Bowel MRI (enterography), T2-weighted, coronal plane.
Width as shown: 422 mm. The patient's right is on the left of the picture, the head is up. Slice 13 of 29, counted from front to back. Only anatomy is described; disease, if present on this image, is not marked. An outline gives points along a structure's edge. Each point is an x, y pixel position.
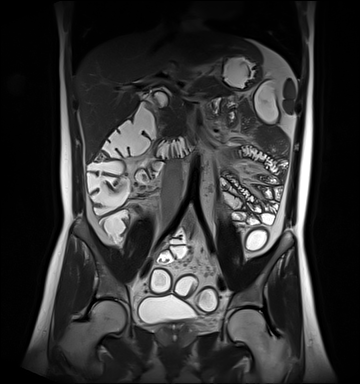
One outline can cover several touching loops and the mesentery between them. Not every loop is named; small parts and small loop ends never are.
Seen on this image: the stomach to the left of the midline, the duodenum on both sides of the midline, the small bowel on both sides of the midline, the cecum to the right of the midline, the ascending colon to the right of the midline, the transverse colon to the right of the midline, the descending colon to the left of the midline and the sigmoid colon on both sides of the midline.
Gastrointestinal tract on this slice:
- Stomach: outline 256,51 262,56 261,79 245,90 237,90 227,86 222,81 220,74 223,59 231,54 249,54
- Duodenum: outline 154,90 163,90 168,94 169,101 165,107 158,109 154,98 150,95; outline 181,134 192,134 195,140 195,148 187,156 164,162 152,154 153,145 157,140 173,138; outline 217,97 222,98 218,108 218,115 215,119 208,120 204,115 205,107 210,101
- Small bowel: outline 155,159 162,161 164,166 153,182 154,187 146,192 138,194 134,187 134,171 140,162; outline 179,227 183,228 187,238 187,243 191,248 191,255 189,259 176,260 168,264 156,263 155,260 157,255 167,246 168,239; outline 230,95 233,95 237,99 245,99 261,123 280,127 289,139 286,178 279,209 271,225 262,224 248,227 236,225 230,217 231,210 224,202 218,188 217,181 220,171 228,169 238,177 243,186 248,188 256,196 260,197 260,193 254,188 253,185 258,182 257,174 267,172 260,163 249,159 234,159 227,152 227,148 232,144 234,138 239,137 248,142 252,140 249,136 240,132 238,125 232,129 229,128 220,117 222,97
- Cecum: outline 123,208 128,210 129,221 123,234 122,240 118,243 115,243 104,232 98,223 98,220 99,218 108,216
- Ascending colon: outline 130,118 138,124 151,143 143,154 123,159 126,165 126,174 130,181 131,191 122,208 117,209 108,215 98,217 93,212 86,189 85,166 98,152 110,133
- Transverse colon: outline 142,101 149,102 152,107 152,113 156,119 155,126 157,132 156,137 153,140 149,139 144,130 132,118 133,114
- Descending colon: outline 255,227 264,227 267,229 269,233 268,240 261,249 257,251 248,251 244,246 244,239 248,231; outline 268,78 273,78 275,80 278,106 280,110 280,119 273,125 265,124 258,119 252,103 254,90 261,82
- Sigmoid colon: outline 156,267 165,268 170,272 173,286 179,276 187,273 191,273 197,277 198,285 187,298 178,297 171,289 165,294 153,294 149,290 148,282 152,270; outline 204,286 212,286 220,296 217,309 210,314 201,311 195,303 197,293